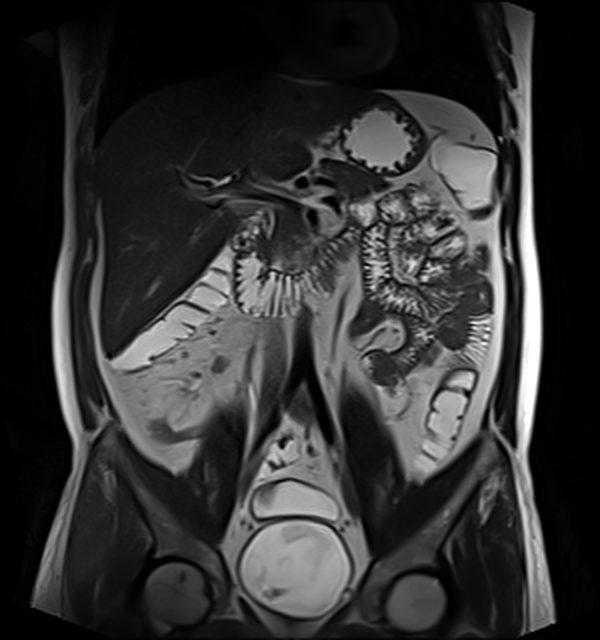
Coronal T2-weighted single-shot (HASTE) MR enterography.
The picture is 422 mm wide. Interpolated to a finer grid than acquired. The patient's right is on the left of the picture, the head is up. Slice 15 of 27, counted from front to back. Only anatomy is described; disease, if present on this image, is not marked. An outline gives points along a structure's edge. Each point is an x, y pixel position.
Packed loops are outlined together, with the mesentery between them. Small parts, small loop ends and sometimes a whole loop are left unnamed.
Seen on this image: the stomach to the left of the midline, the duodenum on both sides of the midline, the small intestine on both sides of the midline, the appendix to the right of the midline, the cecum to the right of the midline, the ascending colon to the right of the midline, the descending colon to the left of the midline and the sigmoid colon on both sides of the midline.
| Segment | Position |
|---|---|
| stomach | outline 382,96 393,98 405,108 419,122 429,142 427,151 413,169 393,177 376,175 356,165 344,155 338,143 342,124 |
| duodenum | outline 348,202 357,202 355,219 361,235 337,266 335,289 327,299 306,305 293,317 279,319 256,319 236,307 232,297 234,252 230,240 242,225 244,216 254,208 265,212 257,249 272,268 291,270 299,268 318,244 333,238 344,227 348,219 |
| small intestine | outline 150,418 159,418 160,420 163,420 169,430 167,432 167,437 177,438 179,443 160,443 159,441 156,441 148,431; outline 282,436 297,438 301,448 299,459 260,477 258,466 268,446; outline 406,184 425,188 444,210 453,212 467,236 467,249 479,246 479,257 489,258 485,275 493,286 493,333 487,353 477,363 452,365 448,356 442,353 429,367 416,365 407,374 403,385 390,395 368,379 360,358 372,348 388,352 399,348 404,343 404,328 400,320 388,317 359,337 352,339 348,335 348,324 356,315 364,295 356,245 362,228 356,219 356,208 360,200 379,198, excluding the area inside outline 390,252 393,252 397,256 397,267 399,268 399,273 401,274 401,277 407,281 400,281 394,275 394,264 392,263 |
| appendix | outline 192,426 197,426 198,430 205,432 205,435 202,435 201,437 194,437 193,439 178,439 177,437 168,437 168,432 173,432 174,434 176,432 187,432 |
| cecum | outline 120,352 133,358 137,366 133,373 120,373 110,367 110,358 |
| ascending colon | outline 224,248 229,248 231,252 229,301 214,311 189,339 178,343 171,351 162,355 155,365 134,373 138,367 134,358 122,350 142,328 183,298 210,267 210,260 |
| descending colon | outline 464,364 473,366 479,377 461,424 461,433 447,457 430,457 420,441 426,435 426,426 422,422 428,415 430,396 446,370; outline 448,140 491,148 499,158 495,172 495,205 483,219 470,217 430,167 428,150 438,147 430,144 443,144 |
| sigmoid colon | outline 280,478 297,478 325,490 337,500 341,510 339,517 335,521 321,517 252,519 248,502 254,488; outline 420,444 430,458 445,458 429,473 422,473 414,467 414,458 420,451 |